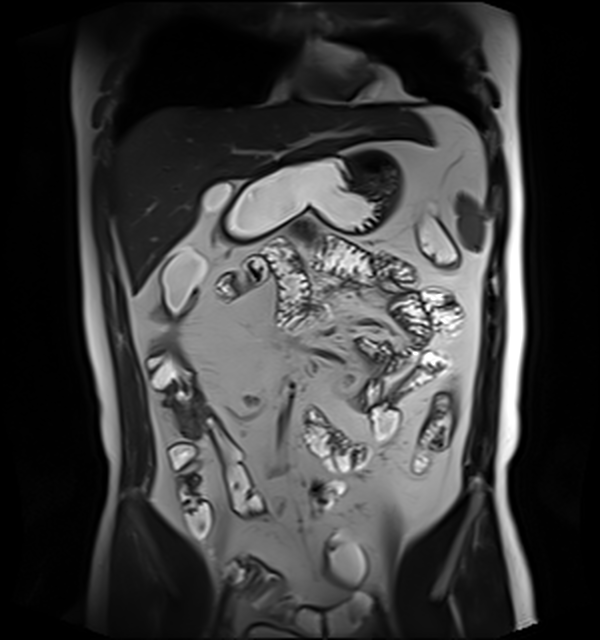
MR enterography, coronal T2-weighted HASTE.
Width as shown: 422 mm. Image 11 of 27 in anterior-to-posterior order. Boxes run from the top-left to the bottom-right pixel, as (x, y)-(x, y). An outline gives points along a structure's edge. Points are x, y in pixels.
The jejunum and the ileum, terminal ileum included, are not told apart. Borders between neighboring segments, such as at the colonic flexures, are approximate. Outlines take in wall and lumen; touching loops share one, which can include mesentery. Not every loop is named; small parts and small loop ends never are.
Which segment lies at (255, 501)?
Small intestine.
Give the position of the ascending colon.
Outline (180, 248) (195, 248) (203, 254) (209, 262) (209, 273) (199, 288) (195, 305) (179, 326) (181, 347) (189, 356) (189, 363) (197, 374) (197, 387) (203, 394) (203, 405) (197, 408) (201, 419) (190, 415) (176, 427) (170, 408) (160, 405) (164, 394) (158, 393) (148, 381) (144, 360) (152, 340) (170, 329) (169, 323) (156, 323) (148, 314) (162, 301) (158, 272) (170, 254).
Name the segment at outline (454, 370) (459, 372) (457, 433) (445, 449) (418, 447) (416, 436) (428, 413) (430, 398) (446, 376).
Descending colon.
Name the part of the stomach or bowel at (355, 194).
Stomach.
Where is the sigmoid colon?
Box (322, 530)-(369, 589); outline (416, 446) (426, 450) (443, 450) (429, 456) (431, 461) (423, 473) (414, 473) (410, 469).
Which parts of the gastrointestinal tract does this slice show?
The slice passes through the stomach on both sides, the small intestine on both sides, the cecum on the right side, the ascending colon on the right side, the descending colon on the left side and the sigmoid colon.